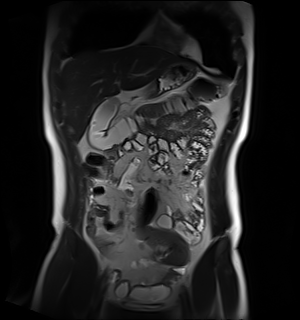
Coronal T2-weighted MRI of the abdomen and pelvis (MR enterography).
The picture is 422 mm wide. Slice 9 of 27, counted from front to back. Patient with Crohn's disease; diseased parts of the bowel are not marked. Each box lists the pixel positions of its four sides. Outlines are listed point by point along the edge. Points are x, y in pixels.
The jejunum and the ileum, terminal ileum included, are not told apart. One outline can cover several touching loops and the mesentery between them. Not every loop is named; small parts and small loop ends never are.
This slice shows the stomach, the small intestine on both sides of the midline, the transverse colon on both sides of the midline and the sigmoid colon.
Stomach: outline (184, 59) (191, 59) (197, 64) (196, 73) (192, 78) (181, 86) (164, 92) (158, 96) (150, 98) (145, 94) (144, 90) (169, 65).
The small intestine lies in 3 separate regions: outline (203, 105) (210, 111) (210, 117) (213, 120) (216, 128) (214, 131) (215, 135) (211, 140) (212, 146) (208, 151) (208, 156) (204, 163) (204, 175) (198, 187) (192, 187) (190, 184) (192, 174) (184, 175) (182, 173) (185, 158) (177, 158) (171, 152) (169, 153) (168, 161) (169, 167) (172, 172) (171, 175) (152, 170) (148, 165) (150, 155) (146, 145) (140, 151) (133, 150) (125, 152) (113, 166) (113, 174) (116, 177) (119, 177) (132, 158) (137, 157) (140, 159) (140, 164) (131, 179) (133, 186) (133, 193) (131, 196) (127, 196) (115, 187) (106, 183) (103, 179) (95, 181) (96, 185) (103, 186) (105, 190) (103, 194) (94, 197) (95, 201) (101, 205) (107, 205) (109, 207) (109, 220) (115, 224) (119, 223) (114, 230) (108, 231) (102, 224) (103, 219) (98, 216) (95, 218) (95, 235) (106, 242) (111, 243) (105, 253) (101, 253) (95, 246) (92, 239) (86, 233) (87, 213) (89, 207) (87, 202) (88, 189) (85, 184) (85, 178) (88, 175) (88, 169) (84, 165) (84, 163) (87, 154) (94, 152) (102, 155) (106, 151) (121, 145) (126, 140) (130, 139) (145, 123) (155, 126) (160, 117) (168, 115) (182, 116) (187, 112) (192, 111), minus the area inside outline (99, 168) (101, 168) (102, 169) (104, 171) (104, 175) (102, 173) (102, 172) (101, 171) (101, 170) (100, 169); outline (114, 269) (118, 269) (120, 271) (120, 279) (127, 280) (131, 286) (137, 284) (152, 285) (163, 283) (168, 279) (170, 271) (177, 277) (175, 279) (176, 282) (170, 285) (171, 291) (166, 298) (153, 303) (139, 303) (126, 297) (119, 298) (115, 295) (115, 285) (110, 283) (107, 278) (108, 273); outline (199, 189) (202, 190) (205, 226) (197, 243) (189, 244) (172, 227) (159, 227) (156, 224) (156, 220) (161, 214) (165, 212) (167, 205) (173, 211) (179, 210) (184, 215) (186, 215) (193, 209) (193, 207) (189, 201) (184, 198) (183, 194) (187, 191) (194, 197).
The transverse colon lies at outline (200, 76) (223, 85) (226, 90) (225, 95) (208, 102) (203, 102) (182, 115) (168, 114) (160, 116) (155, 125) (145, 122) (131, 137) (110, 149) (97, 150) (88, 144) (86, 134) (89, 127) (89, 118) (101, 101) (109, 101) (113, 98) (118, 101) (116, 113) (109, 125) (110, 127) (117, 119) (132, 115) (142, 105) (163, 102) (173, 94) (183, 96) (186, 93) (187, 87) (193, 80).
Sigmoid colon: outline (150, 188) (155, 189) (158, 196) (156, 200) (156, 210) (147, 225) (157, 229) (172, 228) (175, 233) (185, 243) (188, 244) (189, 260) (183, 267) (173, 268) (155, 261) (152, 258) (152, 254) (157, 250) (164, 251) (166, 248) (161, 245) (150, 245) (146, 240) (141, 238) (139, 235) (140, 226) (137, 219) (138, 210) (144, 201) (145, 191).